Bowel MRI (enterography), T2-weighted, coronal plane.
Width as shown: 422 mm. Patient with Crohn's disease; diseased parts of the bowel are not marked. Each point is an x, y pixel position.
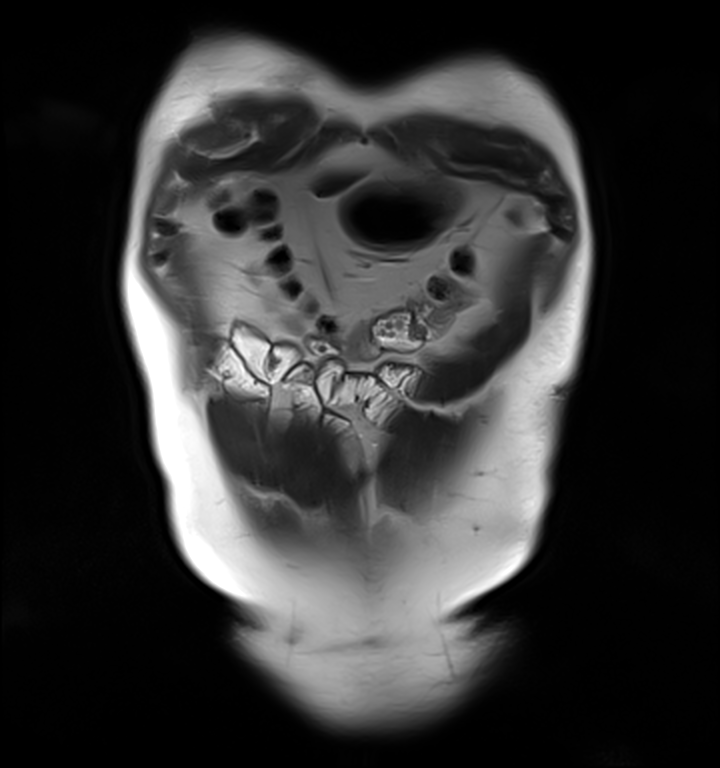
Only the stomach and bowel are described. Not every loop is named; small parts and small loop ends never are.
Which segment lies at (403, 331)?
Transverse colon.
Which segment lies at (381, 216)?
Stomach.
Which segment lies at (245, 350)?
Small intestine.
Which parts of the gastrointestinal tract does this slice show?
The slice passes through the stomach, the small intestine on both sides and the transverse colon on both sides.